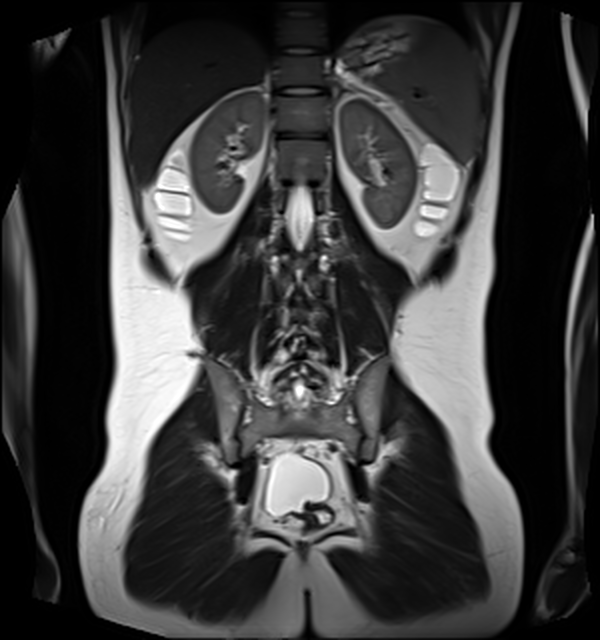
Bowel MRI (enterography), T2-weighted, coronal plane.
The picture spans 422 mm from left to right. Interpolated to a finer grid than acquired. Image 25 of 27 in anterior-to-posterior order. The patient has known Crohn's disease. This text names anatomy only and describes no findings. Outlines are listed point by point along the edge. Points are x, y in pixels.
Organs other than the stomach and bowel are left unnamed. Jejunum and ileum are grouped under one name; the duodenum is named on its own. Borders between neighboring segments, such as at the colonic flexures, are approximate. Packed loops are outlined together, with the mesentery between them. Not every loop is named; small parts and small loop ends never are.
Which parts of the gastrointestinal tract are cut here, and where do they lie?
This slice shows the stomach on the left side, the ascending colon on the right side, the descending colon on the left side and the rectum.
Stomach: outline 372,26 401,28 409,40 409,49 390,59 379,73 364,77 361,83 346,83 332,69 334,58 352,34.
The ascending colon lies at outline 180,148 183,150 183,169 189,176 191,199 195,206 191,216 189,241 168,237 158,225 156,210 152,205 152,186 160,164.
The descending colon is seen at outline 426,140 441,144 459,164 463,177 437,233 431,237 418,237 412,229 418,219 418,206 422,203 422,172 416,154.
The rectum occupies outline 288,450 297,450 329,470 333,478 333,493 327,503 335,512 331,525 302,533 301,519 293,515 274,519 262,509 260,496 266,470 276,454.